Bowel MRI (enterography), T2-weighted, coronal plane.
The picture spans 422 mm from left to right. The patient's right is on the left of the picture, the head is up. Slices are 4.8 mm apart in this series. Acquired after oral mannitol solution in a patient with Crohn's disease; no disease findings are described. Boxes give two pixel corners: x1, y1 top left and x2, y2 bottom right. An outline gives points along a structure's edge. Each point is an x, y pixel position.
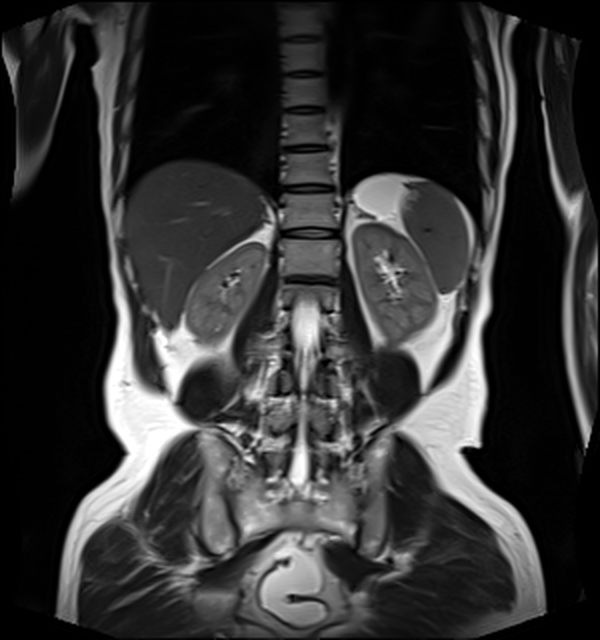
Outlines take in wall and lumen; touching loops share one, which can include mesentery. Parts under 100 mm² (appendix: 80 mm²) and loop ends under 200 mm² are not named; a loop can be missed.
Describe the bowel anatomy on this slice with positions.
Stomach: box x1=350 y1=172 x2=415 y2=223.
The sigmoid colon lies at box x1=276 y1=544 x2=315 y2=561.
The rectum lies at box x1=256 y1=558 x2=329 y2=629.